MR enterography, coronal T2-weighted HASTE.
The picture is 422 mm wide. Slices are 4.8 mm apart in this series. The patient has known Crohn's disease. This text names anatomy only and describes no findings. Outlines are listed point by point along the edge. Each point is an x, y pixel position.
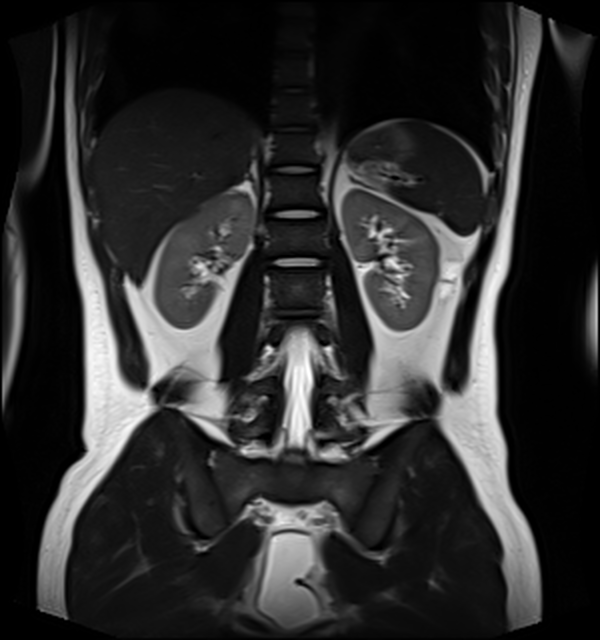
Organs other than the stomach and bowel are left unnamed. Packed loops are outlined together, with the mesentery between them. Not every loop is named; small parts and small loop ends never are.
Seen on this image: the descending colon on the left side, the sigmoid colon and the rectum.
The descending colon occupies outline 446,260 455,260 459,264 459,273 453,291 440,299 436,293 436,282 440,266.
The sigmoid colon is seen at outline 280,512 291,512 299,516 303,520 303,529 276,529 274,522.
The rectum lies at outline 276,530 305,530 315,538 319,550 317,563 307,583 319,596 321,613 311,625 297,631 276,627 254,607 266,542.